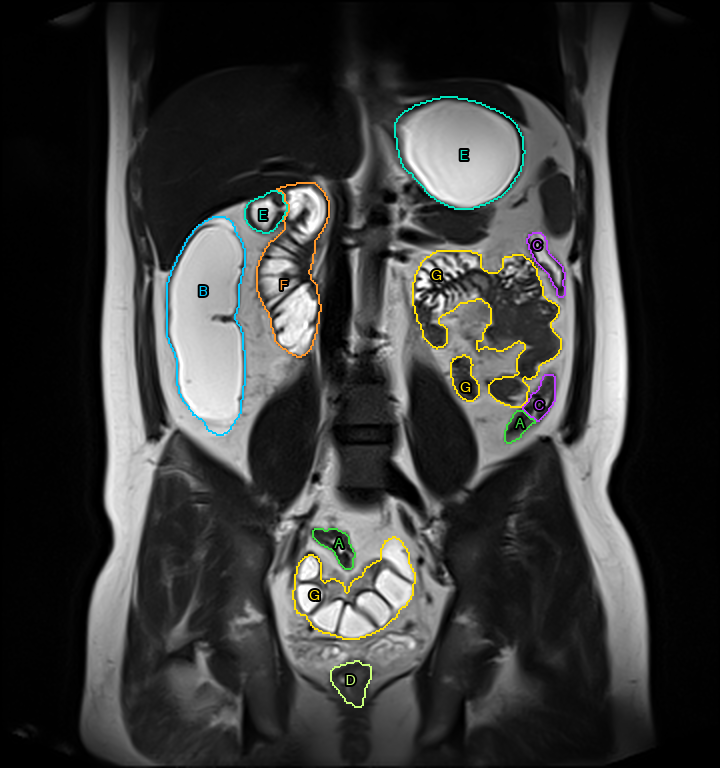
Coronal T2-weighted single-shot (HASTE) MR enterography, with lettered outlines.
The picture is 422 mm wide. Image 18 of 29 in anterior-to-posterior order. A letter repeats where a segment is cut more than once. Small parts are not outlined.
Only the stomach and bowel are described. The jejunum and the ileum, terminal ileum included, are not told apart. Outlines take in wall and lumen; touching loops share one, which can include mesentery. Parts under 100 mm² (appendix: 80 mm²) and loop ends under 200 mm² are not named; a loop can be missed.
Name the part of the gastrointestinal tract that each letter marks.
A: sigmoid colon
B: ascending colon
C: descending colon
D: rectum
E: stomach
F: duodenum
G: small intestine